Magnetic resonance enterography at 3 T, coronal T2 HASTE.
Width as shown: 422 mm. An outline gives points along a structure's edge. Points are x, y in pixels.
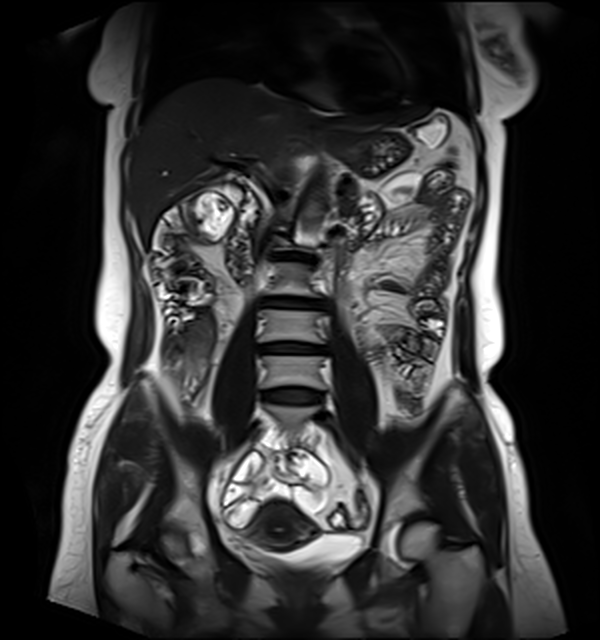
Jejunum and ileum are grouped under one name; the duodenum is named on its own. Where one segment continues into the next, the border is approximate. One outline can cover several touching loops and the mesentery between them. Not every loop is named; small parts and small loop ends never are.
{"stomach": "outline (358, 132) (399, 132) (409, 140) (413, 151) (389, 177) (368, 181) (354, 175) (340, 161) (344, 142) (355, 138)", "duodenum": "outline (240, 180) (249, 182) (249, 187) (257, 192) (261, 202) (261, 215) (253, 230) (255, 277) (247, 289) (238, 289) (224, 269) (228, 232) (236, 223) (236, 206) (244, 201) (244, 190) (236, 183); outline (348, 232) (353, 232) (355, 234) (353, 259) (349, 266) (349, 273) (340, 277) (338, 268) (340, 267) (340, 260) (342, 259) (344, 248) (350, 241) (350, 234)", "jejunum/ileum": "outline (268, 430) (278, 434) (313, 434) (319, 438) (315, 455) (327, 464) (331, 474) (329, 483) (323, 488) (329, 494) (329, 503) (317, 513) (304, 513) (289, 499) (272, 497) (259, 506) (247, 527) (234, 529) (224, 521) (220, 496) (234, 466) (248, 450) (255, 448) (265, 458) (263, 469) (251, 478) (256, 486) (272, 476) (290, 484) (302, 483) (295, 475) (280, 475) (276, 471) (276, 454) (260, 443); outline (434, 168) (447, 168) (451, 172) (453, 187) (447, 195) (460, 208) (465, 208) (470, 198) (471, 203) (451, 252) (451, 279) (443, 292) (447, 302) (445, 337) (439, 344) (425, 393) (412, 397) (404, 382) (396, 381) (390, 375) (394, 369) (391, 355) (386, 355) (383, 363) (375, 367) (368, 365) (358, 347) (354, 330) (398, 324) (414, 329) (418, 322) (408, 313) (408, 296) (389, 289) (371, 292) (377, 307) (369, 312) (367, 323) (362, 323) (358, 316) (370, 309) (364, 299) (368, 278) (397, 274) (406, 280) (416, 279) (426, 265) (428, 232) (422, 229) (403, 237) (388, 237) (377, 247) (362, 247) (354, 251) (356, 234) (350, 230) (356, 223) (354, 216) (358, 213) (358, 202) (366, 194) (377, 198) (386, 218) (413, 210) (416, 207) (416, 184)", "cecum": "outline (214, 350) (203, 399) (197, 407) (192, 407) (182, 401) (178, 384) (160, 365) (160, 358) (164, 354) (211, 354)", "ascending colon": "outline (200, 192) (219, 192) (235, 208) (235, 223) (217, 243) (193, 246) (193, 251) (203, 260) (213, 278) (213, 315) (219, 324) (221, 339) (211, 353) (164, 353) (160, 357) (164, 335) (162, 304) (156, 299) (148, 271) (152, 232) (162, 210) (172, 204) (181, 204)", "transverse colon": "outline (408, 168) (415, 168) (421, 174) (421, 179) (415, 184) (415, 201) (395, 211) (386, 211) (378, 197) (380, 186); outline (436, 114) (445, 114) (449, 118) (451, 129) (443, 145) (430, 149) (412, 135) (412, 128)", "descending colon": "outline (450, 146) (457, 148) (459, 158) (459, 167) (455, 170) (455, 185) (463, 186) (471, 192) (469, 203) (465, 207) (460, 207) (448, 195) (454, 187) (452, 172) (447, 167) (436, 167) (440, 154)", "sigmoid colon": "outline (338, 502) (343, 502) (343, 507) (347, 510) (351, 529) (336, 531) (326, 523) (326, 516); outline (398, 386) (403, 386) (412, 398) (427, 398) (427, 411) (419, 419) (406, 419) (394, 405) (392, 392)"}